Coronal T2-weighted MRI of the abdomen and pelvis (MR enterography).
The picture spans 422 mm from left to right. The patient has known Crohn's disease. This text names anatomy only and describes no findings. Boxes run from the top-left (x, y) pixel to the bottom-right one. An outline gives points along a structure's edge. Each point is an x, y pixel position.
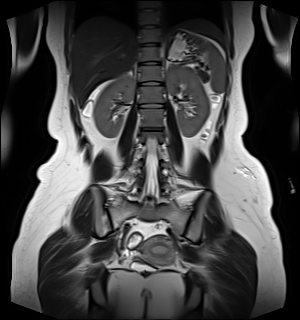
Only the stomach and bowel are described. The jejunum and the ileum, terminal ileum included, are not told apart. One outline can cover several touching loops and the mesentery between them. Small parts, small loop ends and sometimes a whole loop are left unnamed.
The slice passes through the stomach on the left side, the ascending colon on the right side, the descending colon on the left side, the sigmoid colon and the rectum.
The stomach occupies box (165, 31) to (198, 61).
The ascending colon lies at box (82, 100) to (93, 117).
The descending colon lies in 2 separate regions: outline 210,119 213,121 210,134 205,143 199,146 199,137 202,131 204,130 205,125; box (208, 94) to (220, 108).
The sigmoid colon occupies box (126, 231) to (143, 250).
The rectum occupies outline 134,255 136,255 151,266 155,267 156,270 139,271 130,268 128,266 128,263 133,258.